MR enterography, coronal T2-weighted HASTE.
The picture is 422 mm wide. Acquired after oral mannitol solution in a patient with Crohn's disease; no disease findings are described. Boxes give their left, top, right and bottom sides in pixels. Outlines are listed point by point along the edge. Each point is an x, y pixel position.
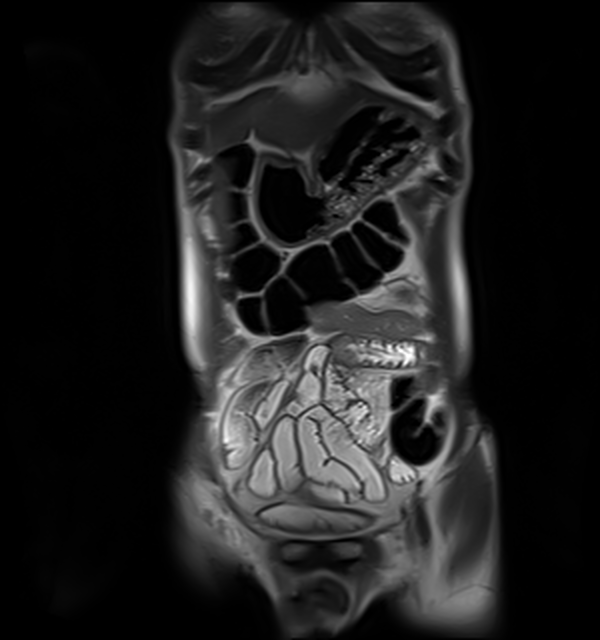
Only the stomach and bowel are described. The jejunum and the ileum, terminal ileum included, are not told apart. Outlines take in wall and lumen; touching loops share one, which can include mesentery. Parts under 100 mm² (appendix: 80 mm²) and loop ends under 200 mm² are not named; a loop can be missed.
Seen on this image: the stomach on both sides of the midline, the small intestine on both sides of the midline, the transverse colon on both sides of the midline and the sigmoid colon to the left of the midline.
Stomach and bowel:
- Stomach: outline (364, 106) (383, 106) (419, 126) (423, 134) (423, 153) (413, 171) (383, 195) (368, 199) (355, 219) (342, 223) (323, 241) (299, 251) (282, 251) (274, 247) (254, 213) (256, 166) (260, 158) (270, 152) (279, 152) (301, 162) (309, 174) (309, 181) (321, 188) (310, 169) (314, 150) (329, 142) (338, 128)
- Small intestine: outline (344, 302) (355, 302) (374, 312) (403, 310) (423, 324) (423, 333) (417, 339) (433, 344) (429, 357) (423, 361) (431, 362) (441, 370) (439, 389) (414, 397) (401, 409) (412, 391) (414, 376) (424, 373) (421, 363) (417, 367) (408, 365) (401, 369) (358, 369) (345, 376) (347, 385) (371, 404) (371, 411) (385, 426) (391, 455) (404, 466) (417, 468) (419, 477) (411, 485) (388, 479) (387, 497) (379, 503) (360, 501) (337, 509) (330, 509) (299, 491) (278, 491) (269, 499) (256, 497) (246, 487) (246, 474) (254, 460) (250, 459) (233, 471) (226, 469) (222, 461) (218, 422) (226, 400) (232, 395) (232, 390) (224, 385) (226, 378) (232, 368) (246, 359) (252, 348) (270, 340) (307, 332) (309, 341) (295, 358) (295, 365) (299, 368) (300, 358) (306, 350) (314, 342) (326, 339) (325, 335) (310, 331) (314, 314) (326, 306), excluding the area inside outline (268, 428) (269, 428) (269, 433) (267, 434) (265, 441) (258, 447) (258, 438) (260, 437) (260, 434) (264, 430) (267, 430)
- Transverse colon: outline (232, 142) (247, 142) (255, 150) (255, 167) (247, 180) (251, 190) (249, 211) (259, 226) (261, 241) (277, 248) (286, 260) (300, 250) (327, 240) (336, 230) (349, 226) (352, 220) (360, 217) (362, 208) (370, 200) (389, 198) (397, 204) (409, 238) (403, 246) (401, 263) (386, 271) (379, 285) (369, 293) (316, 311) (311, 316) (309, 327) (301, 331) (287, 335) (250, 333) (224, 293) (226, 246) (220, 241) (212, 221) (210, 166) (218, 150)
- Sigmoid colon: box left=388, top=374, right=449, bottom=467